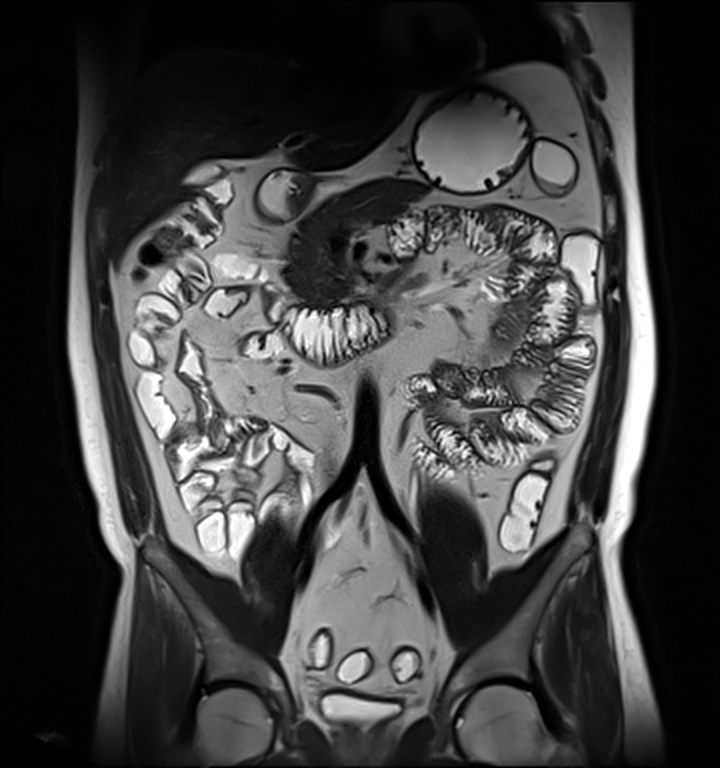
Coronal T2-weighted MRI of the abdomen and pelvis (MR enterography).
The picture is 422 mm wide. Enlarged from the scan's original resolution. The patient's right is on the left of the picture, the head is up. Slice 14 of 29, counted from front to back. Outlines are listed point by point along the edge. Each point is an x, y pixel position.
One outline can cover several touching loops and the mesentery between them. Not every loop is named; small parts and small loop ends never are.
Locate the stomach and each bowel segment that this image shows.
Seen on this image: the stomach on both sides of the midline, the duodenum, the small intestine (jejunum and ileum) on both sides of the midline, the cecum to the right of the midline, the transverse colon on both sides of the midline, the descending colon to the left of the midline and the sigmoid colon on both sides of the midline.
The stomach lies in 2 separate regions: outline 320,176 327,176 331,185 319,195 310,195 307,203 294,213 286,201 288,194 301,188 304,182 311,184; outline 482,80 489,80 494,86 499,84 529,114 533,141 527,159 507,183 491,193 454,195 440,191 422,177 412,161 412,130 446,84.
Duodenum, 3 separate parts: outline 274,168 289,168 303,178 301,187 290,191 285,198 295,214 285,225 266,225 252,205 256,182; outline 284,288 291,288 308,306 324,310 356,300 391,302 399,310 399,325 385,345 337,367 316,367 296,355 280,331 284,307 280,292; outline 400,216 409,220 419,240 419,253 405,271 396,267 396,260 386,243 390,224.
The small intestine (jejunum and ileum) lies in 3 separate regions: outline 222,252 255,260 267,279 279,288 283,300 279,331 285,347 271,361 246,359 236,349 236,340 242,334 268,327 262,311 261,285 255,286 251,299 229,319 212,319 199,305 186,307 181,321 157,342 157,351 165,360 163,393 175,408 179,423 187,424 192,419 192,398 174,375 178,338 180,332 187,332 203,348 207,377 228,414 255,414 275,422 315,454 309,501 293,517 266,515 237,559 202,551 194,535 198,518 182,507 172,479 175,476 181,482 200,466 212,470 222,467 214,455 210,436 174,435 165,445 156,439 136,403 134,382 140,368 126,349 136,300 153,290 168,268 179,268 194,258 209,262, excluding the area inside outline 272,452 281,454 293,477 282,481 256,501 264,479 262,466 and outline 222,472 229,472 235,484 229,501 224,501 216,493; outline 326,518 334,522 351,518 355,522 355,527 333,549 322,543 322,522; outline 432,204 466,208 509,204 551,222 559,240 557,271 569,280 581,309 589,314 597,342 595,369 585,388 583,411 575,431 532,447 517,465 486,465 477,471 460,471 445,481 424,477 412,463 412,444 416,440 428,446 434,444 424,429 422,414 406,399 404,384 414,374 429,372 436,360 476,368 492,361 490,326 500,315 500,304 486,297 482,284 486,276 506,271 508,256 496,253 482,257 461,241 450,241 435,253 422,253 420,240 406,214, excluding the area inside outline 522,380 535,382 533,393 527,401 522,401 518,393 518,384 and outline 450,404 459,404 462,408 471,410 471,415 465,425 450,417 448,413.
The cecum lies at outline 174,436 209,436 213,455 221,462 221,467 212,469 200,465 191,475 178,481 175,475 170,475 164,457 164,446.
Transverse colon, 2 separate parts: outline 220,176 225,176 231,184 231,203 221,208 221,235 209,247 194,251 193,259 179,267 138,263 140,246 153,240 158,228 167,226 168,222 177,222 192,207 194,200 220,181; outline 538,136 549,136 563,142 577,156 577,183 563,197 544,195 530,177 528,154.
The descending colon appears in 2 parts: outline 542,452 555,452 559,458 559,469 553,476 549,491 541,485 512,485 512,480 528,467 530,460; outline 574,228 595,232 601,242 597,266 599,303 593,311 586,311 580,305 574,286 558,267 560,240.
The sigmoid colon lies in 4 separate regions: outline 322,626 333,632 335,653 333,663 325,671 316,671 306,667 306,646 312,634; outline 354,648 369,648 375,658 375,669 367,679 344,685 336,681 334,670 338,660; outline 398,646 415,646 421,652 421,677 409,683 396,683 392,679 388,658; outline 512,486 541,486 547,490 535,543 525,553 508,553 496,543 496,526.